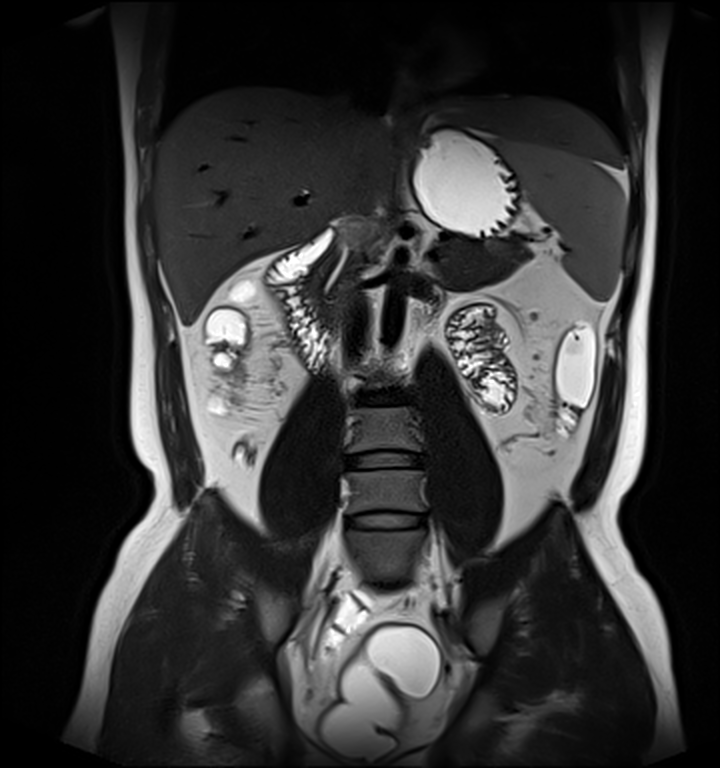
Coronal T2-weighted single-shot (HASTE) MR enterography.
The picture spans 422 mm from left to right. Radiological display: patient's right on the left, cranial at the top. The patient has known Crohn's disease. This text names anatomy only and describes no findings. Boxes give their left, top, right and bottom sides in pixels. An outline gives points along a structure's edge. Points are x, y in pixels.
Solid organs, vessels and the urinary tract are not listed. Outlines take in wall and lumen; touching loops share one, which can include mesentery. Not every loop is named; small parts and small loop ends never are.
The slice passes through the stomach on the left side, the duodenum on the right side, the small intestine (jejunum and ileum), the appendix on the right side, the ascending colon on the right side, the descending colon on the left side, the sigmoid colon and the rectum.
The stomach occupies box left=408, top=124, right=521, bottom=241.
The duodenum lies at outline (326, 226) (337, 230) (337, 239) (307, 276) (305, 293) (313, 300) (319, 319) (335, 332) (337, 343) (333, 359) (314, 375) (296, 359) (274, 302) (264, 291) (262, 276) (276, 256) (309, 242).
Small intestine (jejunum and ileum), 2 separate parts: outline (352, 588) (361, 588) (373, 600) (369, 617) (339, 647) (326, 647) (324, 632) (332, 623) (338, 598); box left=444, top=302, right=517, bottom=415.
The appendix is seen at box left=232, top=438, right=257, bottom=467.
The ascending colon lies in 2 separate regions: box left=202, top=278, right=255, bottom=387; box left=208, top=390, right=245, bottom=415.
Descending colon: box left=552, top=322, right=599, bottom=439.
Sigmoid colon: outline (386, 620) (415, 622) (443, 650) (439, 685) (421, 701) (410, 701) (388, 685) (360, 647) (364, 634).
The rectum occupies box left=314, top=644, right=409, bottom=763.